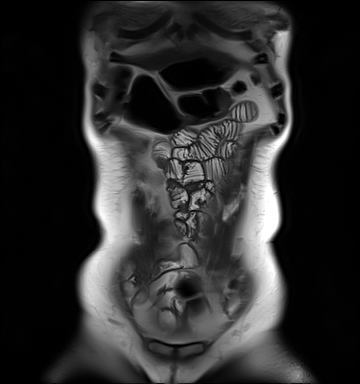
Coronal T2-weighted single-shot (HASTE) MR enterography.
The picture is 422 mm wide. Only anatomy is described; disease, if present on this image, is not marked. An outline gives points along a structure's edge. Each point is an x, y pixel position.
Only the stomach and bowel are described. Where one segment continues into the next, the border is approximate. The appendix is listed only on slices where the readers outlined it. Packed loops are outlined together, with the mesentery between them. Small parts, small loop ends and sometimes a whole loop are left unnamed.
This slice shows the stomach, the small intestine on both sides, the transverse colon on both sides and the sigmoid colon.
The stomach occupies outline 207,52 214,53 235,62 232,73 222,83 208,85 198,89 174,90 160,76 160,71 174,61 189,55.
The small intestine is seen at outline 243,101 253,102 257,107 258,114 255,119 241,124 237,137 238,149 231,161 226,186 222,188 219,181 215,181 214,194 217,209 214,212 207,212 212,225 212,236 209,244 210,251 202,265 179,270 174,290 185,303 184,311 178,318 176,327 172,329 161,328 156,323 151,309 153,301 148,298 139,303 135,302 133,295 124,287 126,280 131,275 130,255 138,248 135,226 136,209 133,194 136,191 139,192 142,197 143,210 148,211 151,215 155,215 157,226 162,220 167,220 170,239 167,247 160,252 165,260 177,260 179,254 177,248 179,244 186,242 188,239 181,235 174,223 175,210 170,205 166,189 167,178 153,158 153,147 158,140 168,139 174,132 183,127 200,130 211,123 226,118 230,109, excluding the area inside outline 195,242 196,244 196,245 199,248 199,249 200,250 199,251 199,255 198,256 197,250 195,247.
The transverse colon appears in 2 parts: outline 119,67 127,67 132,71 129,89 137,75 149,75 156,81 178,110 177,100 179,96 200,93 206,89 217,87 227,91 230,94 232,102 222,117 198,124 187,124 170,133 160,133 136,126 128,122 123,115 113,107 115,88 112,79 114,72; outline 237,81 242,81 246,87 242,93 234,95 231,90 233,84.
Sigmoid colon: outline 186,272 194,273 201,281 201,292 199,296 204,298 205,301 202,310 195,314 185,312 185,304 187,300 182,298 175,290 175,285 180,274.